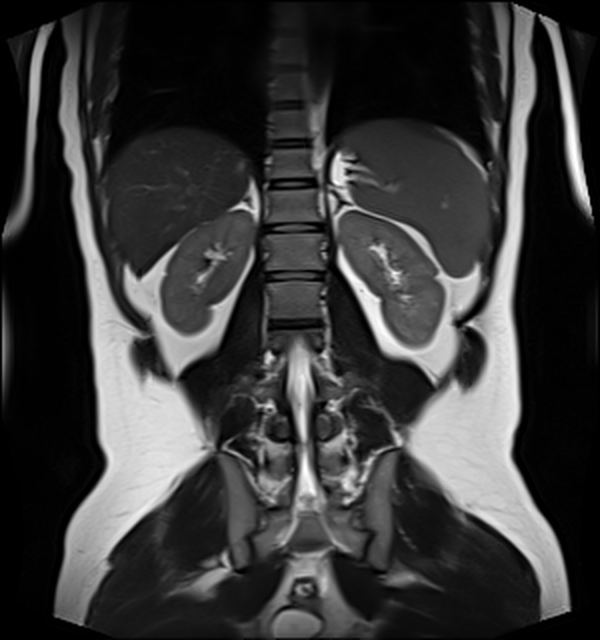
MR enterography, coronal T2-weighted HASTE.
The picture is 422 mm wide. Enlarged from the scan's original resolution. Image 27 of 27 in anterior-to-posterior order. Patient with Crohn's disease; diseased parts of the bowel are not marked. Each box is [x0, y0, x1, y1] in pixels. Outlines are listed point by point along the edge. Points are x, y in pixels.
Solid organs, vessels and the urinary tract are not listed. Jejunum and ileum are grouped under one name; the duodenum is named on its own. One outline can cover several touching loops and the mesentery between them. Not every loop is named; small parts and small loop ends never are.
The slice passes through the stomach and the rectum.
The stomach lies at box [324, 148, 363, 189].
The rectum is seen at box [270, 576, 325, 639].